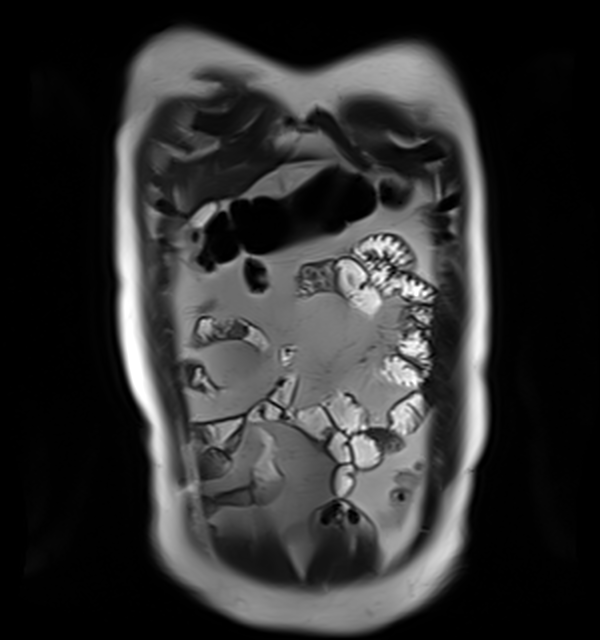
MR enterography, coronal T2-weighted HASTE.
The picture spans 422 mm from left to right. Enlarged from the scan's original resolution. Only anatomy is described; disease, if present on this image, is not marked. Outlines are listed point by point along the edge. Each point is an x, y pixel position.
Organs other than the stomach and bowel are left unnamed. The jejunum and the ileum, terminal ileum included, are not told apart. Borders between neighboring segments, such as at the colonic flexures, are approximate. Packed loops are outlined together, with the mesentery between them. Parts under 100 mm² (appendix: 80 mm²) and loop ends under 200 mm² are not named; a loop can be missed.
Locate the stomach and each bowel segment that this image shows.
Small bowel, 4 separate parts: outline 180,360 201,362 209,377 218,386 225,386 227,389 210,397 190,389 187,385 182,387 178,383 176,369; outline 378,232 397,234 411,246 415,254 413,271 433,284 439,297 431,340 433,367 425,388 431,404 429,411 419,427 403,438 405,445 401,451 386,455 379,467 357,474 355,489 349,496 369,516 373,531 320,533 317,541 299,545 282,541 282,534 292,524 307,522 318,506 334,497 330,491 330,474 336,464 303,433 279,421 263,424 275,440 275,463 283,474 279,495 265,505 222,505 206,519 198,496 207,494 213,498 218,492 249,484 262,444 252,428 246,427 237,449 231,454 231,469 217,479 202,479 198,467 202,448 192,439 192,424 241,414 261,400 286,371 276,355 280,346 293,344 297,348 291,366 299,378 293,400 296,408 319,404 328,394 343,390 353,394 363,406 370,426 385,426 390,406 410,391 380,375 382,358 394,351 404,323 402,312 406,302 401,297 384,297 375,315 364,315 335,291 298,295 294,285 294,274 304,262 345,256 364,236; outline 200,316 211,316 216,320 245,318 265,332 269,340 269,351 262,353 243,339 224,339 205,347 194,347 192,330; outline 244,258 255,258 265,266 269,289 263,295 254,295 244,285.
Transverse colon: outline 336,164 363,174 374,184 382,178 409,182 413,190 411,201 399,211 378,205 371,215 352,223 339,235 316,237 271,255 242,251 211,273 192,267 192,250 184,239 186,230 201,230 218,208 225,210 234,198 258,194 281,198 303,186 322,168.
The sigmoid colon lies at outline 414,460 423,462 425,471 419,474 419,485 411,494 407,517 401,527 384,527 376,510 394,509 388,503 388,492 402,484 396,483 392,476 400,468 411,470.